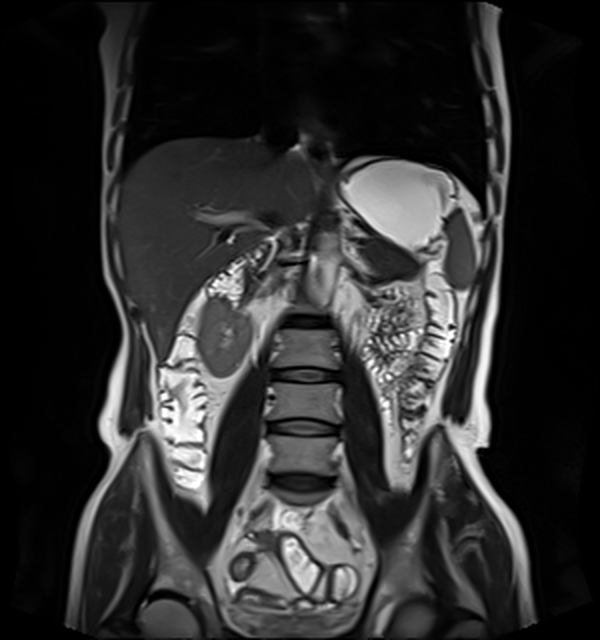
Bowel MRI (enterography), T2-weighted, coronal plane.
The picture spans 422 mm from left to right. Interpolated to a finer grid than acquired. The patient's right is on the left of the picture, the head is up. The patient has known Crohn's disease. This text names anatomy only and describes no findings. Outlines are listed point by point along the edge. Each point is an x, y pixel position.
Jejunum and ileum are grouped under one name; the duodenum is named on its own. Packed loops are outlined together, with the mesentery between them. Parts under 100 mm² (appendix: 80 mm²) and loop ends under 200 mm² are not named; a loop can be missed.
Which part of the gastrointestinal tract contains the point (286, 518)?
Small bowel.
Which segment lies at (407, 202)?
Stomach.
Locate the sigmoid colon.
Outline (280, 532) (297, 534) (309, 553) (324, 566) (351, 564) (359, 574) (355, 595) (341, 603) (310, 603) (307, 597) (302, 597) (288, 581) (272, 549) (272, 540).
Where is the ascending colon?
Outline (190, 308) (193, 315) (187, 320) (187, 325) (195, 334) (199, 371) (209, 396) (205, 418) (207, 471) (201, 487) (195, 493) (184, 495) (174, 489) (172, 468) (166, 457) (158, 415) (156, 364) (170, 353) (176, 332).
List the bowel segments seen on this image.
The slice passes through the stomach on the left side, the duodenum, the small bowel on both sides, the ascending colon on the right side, the descending colon on the left side and the sigmoid colon.